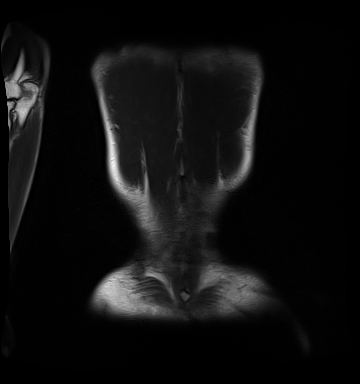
MR enterography, coronal T2-weighted HASTE.
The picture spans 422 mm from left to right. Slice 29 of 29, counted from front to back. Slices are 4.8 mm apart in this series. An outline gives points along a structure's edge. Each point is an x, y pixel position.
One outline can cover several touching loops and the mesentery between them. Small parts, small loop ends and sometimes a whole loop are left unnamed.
No stomach, small bowel, colon or rectum is identified on this slice.